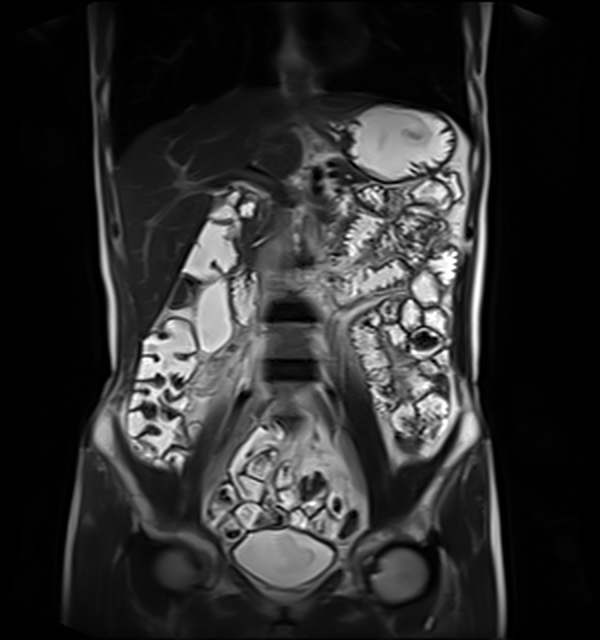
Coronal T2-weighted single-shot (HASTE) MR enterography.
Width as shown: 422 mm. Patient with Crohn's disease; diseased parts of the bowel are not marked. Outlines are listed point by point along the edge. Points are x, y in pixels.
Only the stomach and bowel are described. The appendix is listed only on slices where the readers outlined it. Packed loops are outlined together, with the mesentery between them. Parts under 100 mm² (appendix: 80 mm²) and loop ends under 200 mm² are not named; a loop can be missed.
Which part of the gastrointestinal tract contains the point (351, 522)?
Sigmoid colon.
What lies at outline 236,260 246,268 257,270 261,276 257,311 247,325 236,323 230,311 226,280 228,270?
Duodenum.
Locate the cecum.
Outline 168,392 171,397 165,405 181,418 189,436 189,449 170,447 161,454 159,465 152,465 144,461 128,441 128,396 159,402.
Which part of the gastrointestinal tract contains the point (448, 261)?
Small intestine.
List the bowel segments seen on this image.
This slice shows the stomach to the left of the midline, the duodenum on both sides of the midline, the small intestine on both sides of the midline, the cecum to the right of the midline, the ascending colon to the right of the midline, the transverse colon to the right of the midline, the descending colon to the left of the midline and the sigmoid colon.